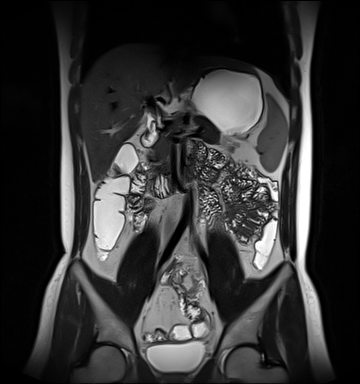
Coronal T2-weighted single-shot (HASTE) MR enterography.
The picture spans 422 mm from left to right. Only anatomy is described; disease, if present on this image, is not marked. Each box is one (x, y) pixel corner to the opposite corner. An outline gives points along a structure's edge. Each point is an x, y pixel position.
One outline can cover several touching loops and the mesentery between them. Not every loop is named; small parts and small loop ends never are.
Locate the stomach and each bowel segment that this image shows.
This slice shows the stomach, the duodenum on both sides of the midline, the jejunum/ileum on both sides of the midline, the ascending colon to the right of the midline, the descending colon to the left of the midline and the sigmoid colon.
The stomach lies at box (189, 68) to (264, 135).
The duodenum lies in 3 separate regions: box (139, 117) to (159, 148); box (149, 173) to (175, 198); outline 199,141 210,148 207,157 198,176 194,176 190,181 187,181 184,184 180,184 177,180 181,176 184,176 184,166 187,163 188,155 192,152 192,147.
Jejunum/ileum, 4 separate parts: outline 143,162 149,165 151,172 145,195 152,198 154,205 149,212 144,227 139,232 136,232 126,211 126,197 130,189 131,177 137,167; box (141, 323) to (192, 345); outline 175,258 177,258 181,262 182,266 187,269 187,274 182,282 187,292 193,284 191,279 192,277 194,277 196,281 199,279 204,281 203,293 197,307 202,308 205,310 200,313 199,320 195,319 191,321 179,308 178,295 170,285 171,275 176,264; outline 211,148 231,157 237,162 254,166 260,173 258,181 266,188 269,198 278,204 278,210 275,209 272,212 271,216 262,225 257,237 254,237 246,245 239,243 235,235 226,231 219,223 208,225 200,219 198,199 199,175, minus the area inside outline 219,195 221,195 221,198 222,199 222,201 223,202 223,206 220,202 220,198 219,197.
Ascending colon: outline 124,143 130,143 135,147 139,162 129,176 129,189 125,197 126,219 124,227 106,259 101,262 97,258 92,234 93,194 97,185 111,166 112,158.
Descending colon, 2 separate parts: outline 275,210 278,211 279,223 273,249 269,258 266,259 254,254 253,244 260,234 263,225 272,216; outline 260,176 267,176 277,181 279,186 278,201 273,201 270,198 267,189 268,186 262,184 259,181.
The sigmoid colon lies in 3 separate regions: outline 173,258 175,259 175,264 173,271 170,275 170,284 161,285 160,275 165,270; outline 203,311 206,311 210,316 210,331 207,336 201,339 192,339 193,330 189,325 195,320 199,321; box (252, 255) to (268, 270).